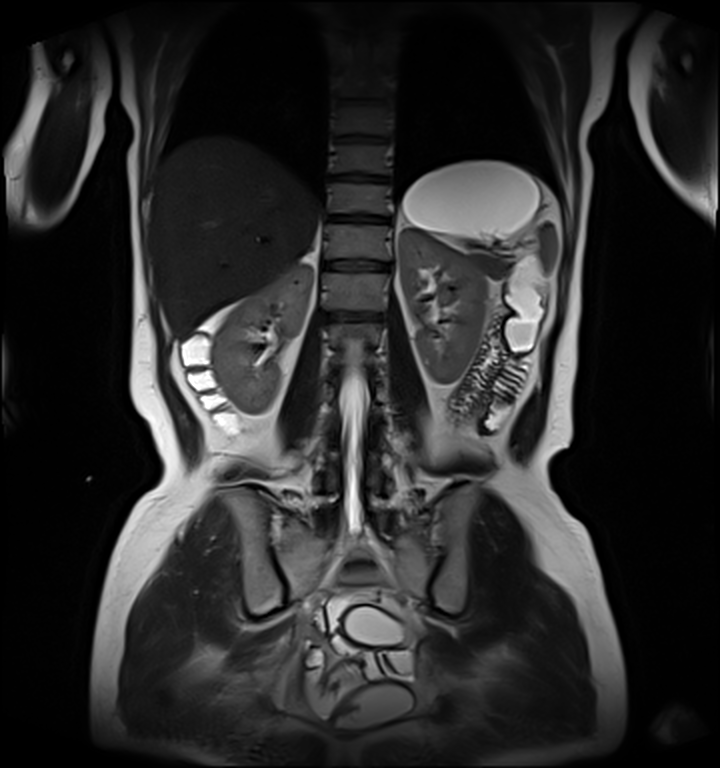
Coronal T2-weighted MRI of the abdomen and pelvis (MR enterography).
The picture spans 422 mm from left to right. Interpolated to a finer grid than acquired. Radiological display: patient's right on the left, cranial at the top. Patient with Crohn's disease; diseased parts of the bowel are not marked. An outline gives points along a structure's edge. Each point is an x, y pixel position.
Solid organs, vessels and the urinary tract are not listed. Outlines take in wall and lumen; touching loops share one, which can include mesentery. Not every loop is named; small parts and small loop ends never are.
Stomach: outline 482,156 521,164 543,186 543,207 527,231 503,243 484,243 457,235 426,233 404,219 402,196 414,180 452,162.
The small bowel lies in 2 separate regions: outline 332,592 349,596 347,607 339,614 339,631 345,639 370,650 405,648 411,658 413,679 411,685 379,677 358,683 339,698 324,721 304,695 300,672 304,663 302,642 308,636 325,642 326,672 344,659 328,645 328,638 322,637 312,627 314,608 319,608 322,600; outline 500,310 505,314 501,324 503,349 510,356 525,354 531,360 525,389 511,405 490,401 479,421 458,421 446,407 446,396 466,377 484,326.
The ascending colon occupies outline 224,306 225,317 215,332 211,363 243,416 243,427 233,437 224,435 204,413 178,367 178,346.
The descending colon appears in 2 parts: outline 490,402 515,406 505,427 493,437 478,435 476,427 476,422 486,415; outline 522,258 535,258 541,262 535,289 541,294 545,317 533,353 510,355 504,349 502,337 506,315 502,286 508,279 512,264.
The sigmoid colon lies at outline 348,604 373,604 399,616 409,628 407,645 370,649 348,641 340,631 340,614.
The rectum occupies outline 374,680 407,686 417,696 417,707 387,725 363,733 332,731 328,716 346,692.